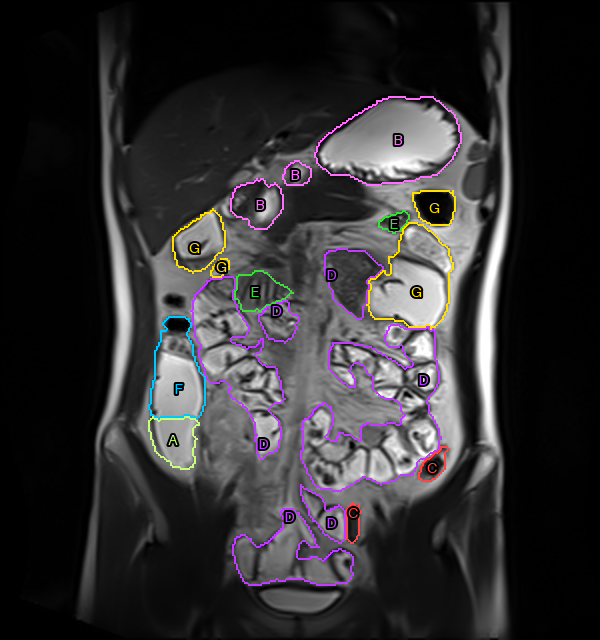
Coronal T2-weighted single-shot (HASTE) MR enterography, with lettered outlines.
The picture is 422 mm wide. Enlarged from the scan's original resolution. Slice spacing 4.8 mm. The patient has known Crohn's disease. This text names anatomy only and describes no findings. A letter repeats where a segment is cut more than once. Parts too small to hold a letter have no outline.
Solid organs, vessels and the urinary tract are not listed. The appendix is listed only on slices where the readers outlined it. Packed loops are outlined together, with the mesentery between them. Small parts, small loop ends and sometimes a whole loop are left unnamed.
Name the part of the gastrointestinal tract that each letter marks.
A: cecum
B: stomach
C: sigmoid colon
D: small intestine
E: duodenum
F: ascending colon
G: transverse colon